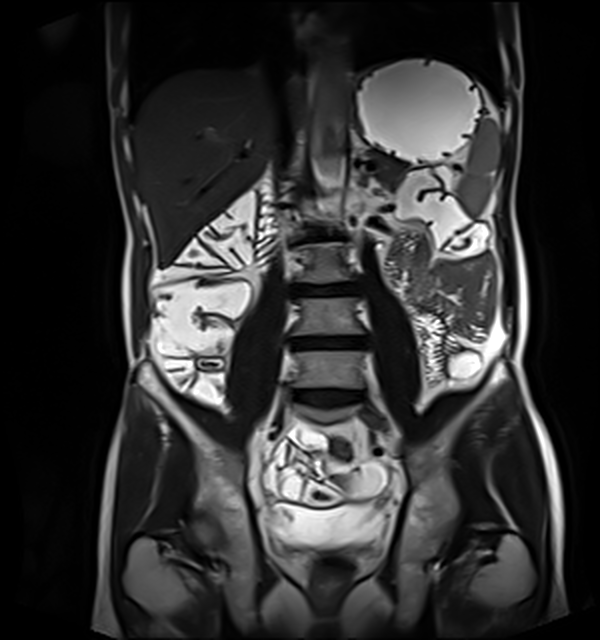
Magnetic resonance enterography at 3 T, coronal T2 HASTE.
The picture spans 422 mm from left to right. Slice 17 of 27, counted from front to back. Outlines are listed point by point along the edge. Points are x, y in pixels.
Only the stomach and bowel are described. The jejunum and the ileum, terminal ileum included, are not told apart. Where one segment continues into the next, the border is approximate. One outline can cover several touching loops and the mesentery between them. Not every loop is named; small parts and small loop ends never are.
The stomach occupies outline 408,56 439,58 465,70 475,80 485,100 485,111 477,131 463,149 443,163 415,169 360,139 352,101 362,76 382,64.
The duodenum occupies outline 266,172 273,176 277,186 279,253 265,273 258,273 252,260 258,245 256,218 262,199 260,180.
The jejunum/ileum lies in 3 separate regions: outline 168,356 223,360 227,364 223,372 225,401 214,407 203,399 188,397 183,391 174,389 162,373 162,364; outline 296,420 303,420 329,436 329,451 321,456 326,476 345,474 370,458 379,458 389,468 387,487 365,503 340,503 333,507 306,507 260,487 258,478 270,463 270,448; outline 400,230 429,232 438,242 461,250 466,258 491,254 495,264 493,321 489,335 479,345 458,345 452,349 445,360 443,379 437,383 428,383 424,377 420,338 382,269 384,248 380,244 387,244.
Cecum: outline 202,312 219,314 233,326 235,345 231,351 221,359 198,359 183,355 160,357 160,352 152,345 152,336 158,328 195,328 202,321.
Ascending colon: outline 252,186 261,190 261,199 255,218 255,253 251,263 237,274 249,280 253,290 251,303 243,317 232,325 219,313 202,311 201,325 198,323 189,329 156,327 150,321 150,314 154,311 150,291 154,270 171,266 204,224 231,206 244,190.
The descending colon lies in 2 separate regions: outline 432,164 447,166 455,172 453,193 463,209 472,218 481,218 489,224 489,253 466,257 461,249 438,241 423,223 390,217 392,200 402,178 410,170; outline 458,346 477,348 485,356 485,361 478,365 473,359 460,359 457,355 450,355.
The sigmoid colon lies in 2 separate regions: outline 332,436 343,436 349,442 353,452 351,461 338,461 330,453; outline 448,356 473,360 481,369 467,385 450,387 444,379.